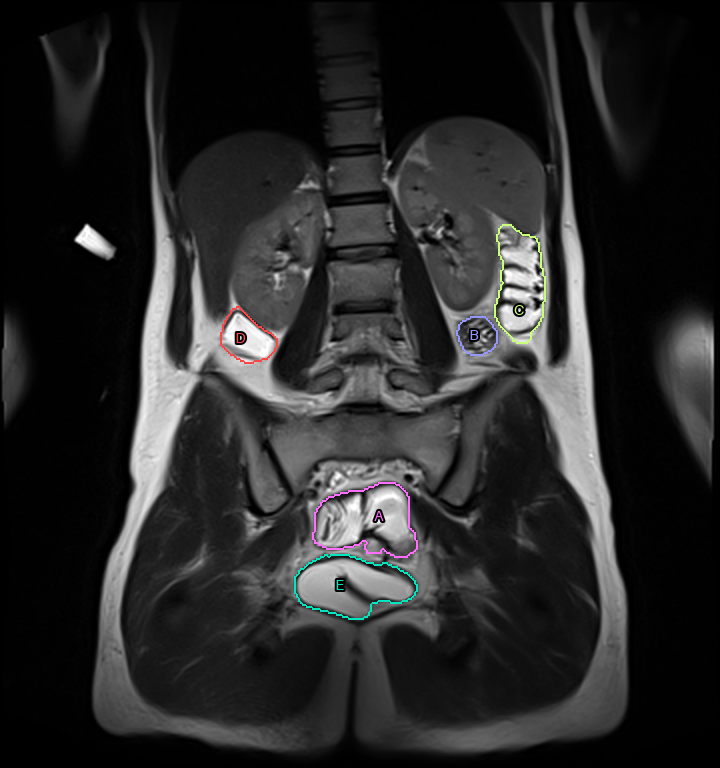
Bowel MRI (enterography), T2-weighted, coronal plane, with regions outlined and lettered.
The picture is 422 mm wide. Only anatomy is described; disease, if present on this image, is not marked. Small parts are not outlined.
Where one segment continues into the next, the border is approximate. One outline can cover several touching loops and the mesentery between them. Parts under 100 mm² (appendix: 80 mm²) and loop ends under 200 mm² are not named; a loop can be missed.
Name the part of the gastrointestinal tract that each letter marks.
A: sigmoid colon
B: small intestine
C: descending colon
D: ascending colon
E: rectum